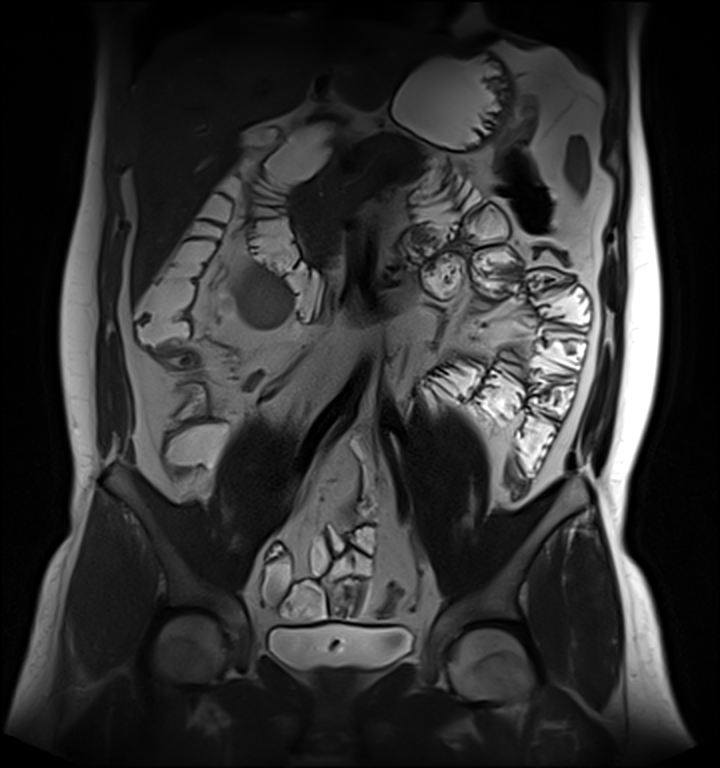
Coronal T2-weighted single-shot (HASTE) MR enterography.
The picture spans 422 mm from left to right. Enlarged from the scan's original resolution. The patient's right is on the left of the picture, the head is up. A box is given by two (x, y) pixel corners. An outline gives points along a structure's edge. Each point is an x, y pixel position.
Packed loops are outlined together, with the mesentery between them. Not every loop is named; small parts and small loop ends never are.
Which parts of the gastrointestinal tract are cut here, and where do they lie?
The slice passes through the stomach on the patient's left, the duodenum on both sides of the midline, the small bowel on both sides of the midline, the cecum on the patient's right, the ascending colon on the patient's right, the descending colon on the patient's left and the sigmoid colon.
The stomach occupies box (388, 52)-(515, 153).
The duodenum appears in 2 parts: outline (316, 124) (329, 128) (325, 140) (329, 157) (309, 181) (289, 196) (287, 213) (303, 255) (323, 270) (329, 287) (323, 315) (311, 323) (302, 323) (292, 309) (292, 298) (284, 284) (256, 265) (246, 249) (244, 184) (256, 164) (292, 132); outline (436, 166) (445, 168) (443, 177) (459, 216) (457, 235) (421, 272) (419, 289) (408, 293) (392, 275) (398, 267) (394, 242) (414, 221) (406, 207) (408, 192).
The small bowel appears in 2 parts: outline (358, 428) (369, 430) (367, 453) (375, 468) (375, 477) (371, 479) (377, 498) (377, 547) (369, 617) (319, 625) (282, 621) (260, 603) (258, 588) (266, 548) (274, 540) (281, 540) (293, 556) (295, 575) (308, 575) (312, 540) (328, 522) (342, 519) (342, 512) (358, 493) (362, 476) (368, 475) (364, 462) (350, 447) (350, 438); outline (440, 164) (467, 174) (486, 198) (505, 210) (513, 228) (509, 243) (528, 266) (553, 264) (573, 272) (593, 302) (587, 357) (573, 409) (533, 479) (522, 473) (512, 457) (517, 421) (498, 427) (463, 405) (428, 411) (412, 393) (418, 378) (452, 354) (491, 360) (504, 344) (517, 344) (529, 352) (534, 337) (522, 323) (526, 310) (521, 307) (502, 303) (478, 315) (470, 309) (469, 289) (449, 301) (436, 301) (420, 289) (422, 272) (456, 241) (460, 223) (444, 177) (446, 168).
Cecum: box (160, 416)-(229, 487).
The ascending colon appears in 2 parts: outline (218, 186) (225, 186) (235, 207) (221, 247) (199, 280) (191, 310) (193, 337) (189, 345) (199, 354) (199, 367) (193, 371) (172, 371) (138, 345) (130, 308) (168, 261) (202, 204); box (172, 376)-(215, 425).
The descending colon appears in 2 parts: box (492, 150)-(557, 239); outline (542, 242) (553, 242) (556, 246) (567, 250) (571, 256) (571, 265) (569, 267) (560, 265) (560, 262) (554, 259) (554, 256) (549, 251) (546, 251) (537, 261) (534, 261) (532, 259) (532, 246).
The sigmoid colon appears in 2 parts: outline (388, 582) (397, 582) (405, 593) (399, 600) (393, 617) (374, 619) (370, 617) (370, 612) (384, 599) (384, 588); box (504, 478)-(531, 501).